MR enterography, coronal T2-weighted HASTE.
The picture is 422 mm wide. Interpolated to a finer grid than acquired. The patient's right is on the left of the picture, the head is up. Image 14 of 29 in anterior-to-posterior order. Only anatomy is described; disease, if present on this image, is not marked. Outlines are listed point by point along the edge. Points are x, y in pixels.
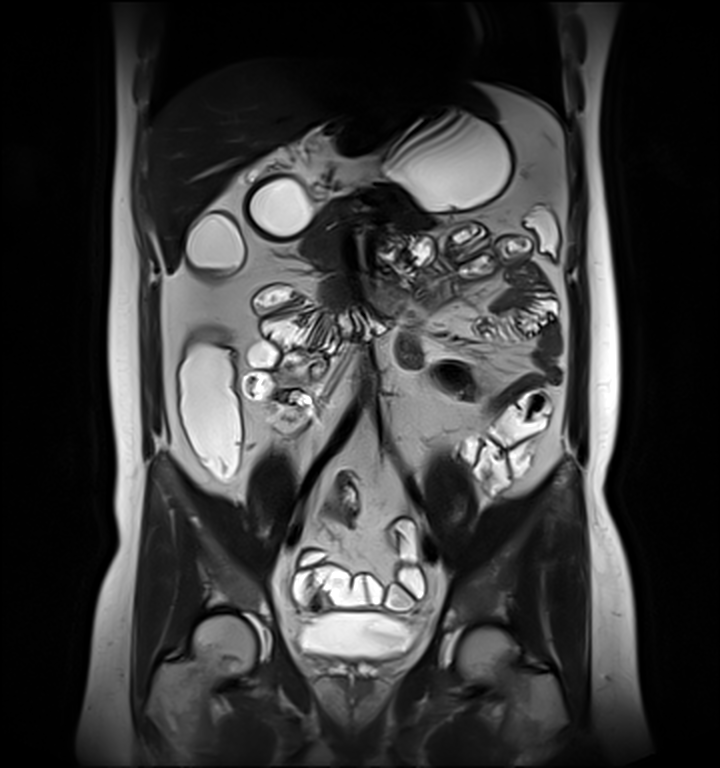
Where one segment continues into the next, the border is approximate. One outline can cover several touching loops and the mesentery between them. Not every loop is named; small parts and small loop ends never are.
This slice shows the stomach on both sides of the midline, the duodenum, the small intestine on both sides of the midline, the cecum on the patient's right, the ascending colon on the patient's right, the transverse colon on the patient's right, the descending colon on the patient's left and the sigmoid colon.
{"stomach": "outline 270,174 297,176 319,200 313,223 299,237 285,243 262,239 248,225 242,209 248,188; outline 452,110 471,110 497,122 513,144 515,173 503,195 479,209 430,213 390,183 380,166 384,156 414,130 441,120", "duodenum": "outline 394,234 415,234 421,238 409,250 415,277 409,286 407,303 393,318 393,325 385,335 369,343 344,341 338,345 338,340 326,329 322,314 352,304 376,307 376,254 382,240", "small intestine": "outline 268,282 287,282 319,304 325,329 341,346 331,379 315,398 317,415 309,421 293,407 252,401 238,389 238,378 246,365 246,348 260,335 258,320 250,309 250,296; outline 396,516 409,516 417,524 417,565 427,580 425,597 411,611 328,609 316,613 294,605 288,588 296,558 306,546 325,550 330,562 350,572 371,572 389,584 398,571 400,558 386,535 386,526; outline 400,336 415,340 423,354 421,365 408,367 398,359 396,344; outline 464,220 483,222 494,236 521,234 533,242 531,257 547,274 559,300 557,317 563,336 559,358 563,377 559,385 545,388 553,402 553,415 547,429 531,438 533,463 523,477 493,497 458,459 456,448 466,436 486,431 492,421 488,413 490,400 496,394 522,374 536,369 530,359 536,340 488,341 476,333 476,322 492,317 488,311 490,302 508,287 501,273 472,281 463,293 446,301 437,311 426,311 410,291 416,277 410,250 420,243 420,234 441,236", "cecum": "outline 204,454 239,458 241,463 229,483 216,483 207,473 200,471 198,460", "ascending colon": "outline 204,324 225,328 237,350 237,389 245,426 245,449 237,457 196,453 176,413 180,350 186,336", "transverse colon": "outline 210,210 231,212 247,244 247,259 241,271 225,283 198,279 184,259 188,230", "descending colon": "outline 536,202 543,202 559,216 563,247 557,265 548,265 538,255 536,240 522,227 522,218", "sigmoid colon": "outline 342,470 357,474 361,509 353,520 353,529 346,529 339,519 330,519 318,511 318,506 334,489 336,476; outline 442,360 465,360 473,368 475,379 481,386 481,397 477,401 460,401 457,391 452,395 434,385 430,368"}